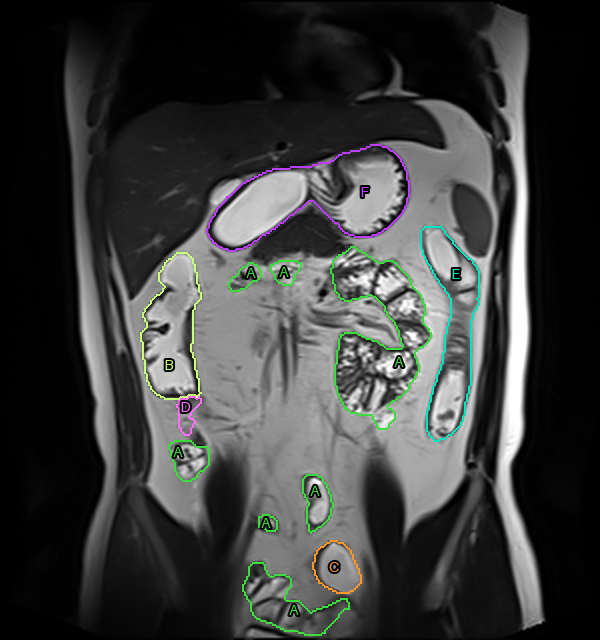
Magnetic resonance enterography at 3 T, coronal T2 HASTE, with lettered outlines.
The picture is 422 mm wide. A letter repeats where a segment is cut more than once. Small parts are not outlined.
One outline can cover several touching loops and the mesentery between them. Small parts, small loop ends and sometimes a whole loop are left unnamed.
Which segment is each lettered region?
A: small intestine
B: ascending colon
C: sigmoid colon
D: cecum
E: descending colon
F: stomach